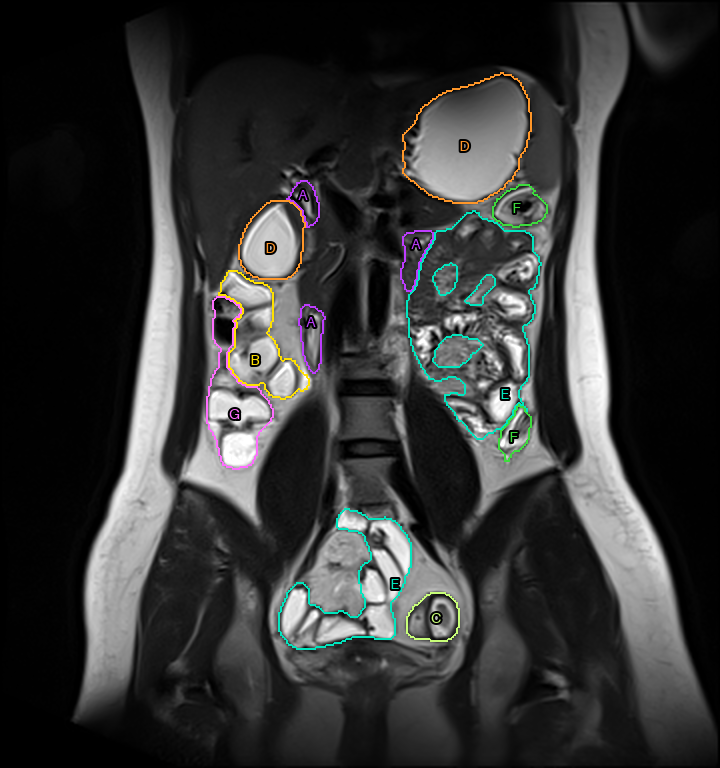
Coronal T2-weighted MRI of the abdomen and pelvis (MR enterography), with lettered outlines.
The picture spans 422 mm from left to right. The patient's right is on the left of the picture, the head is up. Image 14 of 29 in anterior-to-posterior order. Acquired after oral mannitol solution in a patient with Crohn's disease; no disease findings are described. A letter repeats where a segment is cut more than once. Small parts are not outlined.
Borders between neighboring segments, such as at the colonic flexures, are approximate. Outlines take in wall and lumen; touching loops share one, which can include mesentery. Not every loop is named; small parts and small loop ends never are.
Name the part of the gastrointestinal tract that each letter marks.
A: duodenum
B: transverse colon
C: sigmoid colon
D: stomach
E: small intestine
F: descending colon
G: ascending colon